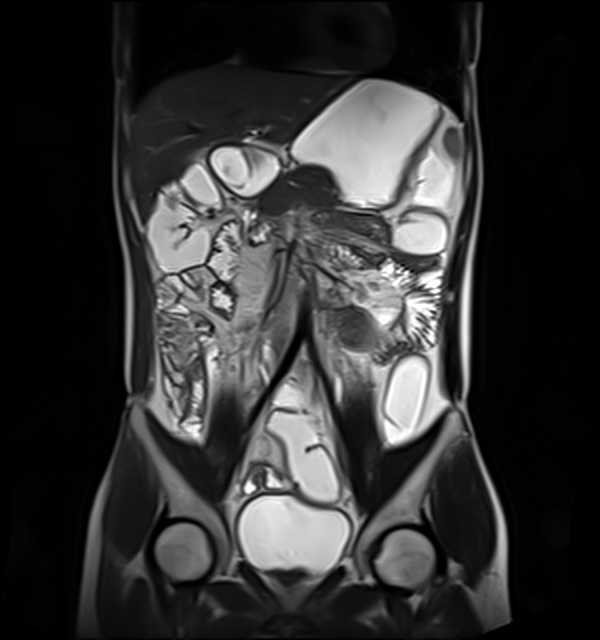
Coronal T2-weighted single-shot (HASTE) MR enterography.
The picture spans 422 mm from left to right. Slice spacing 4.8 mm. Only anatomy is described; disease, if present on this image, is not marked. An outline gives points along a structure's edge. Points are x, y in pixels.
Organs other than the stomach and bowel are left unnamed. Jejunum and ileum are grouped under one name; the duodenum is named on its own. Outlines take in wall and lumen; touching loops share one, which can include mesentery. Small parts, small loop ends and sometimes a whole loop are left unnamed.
Seen on this image: the stomach on both sides, the jejunum/ileum on both sides, the appendix on the right side, the ascending colon on the right side, the transverse colon on the right side, the descending colon on the left side and the sigmoid colon.
{"stomach": "outline (224, 142) (273, 150) (283, 160) (281, 175) (255, 199) (238, 199) (230, 195) (212, 177) (206, 165) (206, 152); outline (366, 74) (387, 76) (419, 86) (437, 96) (443, 106) (443, 117) (411, 168) (401, 199) (383, 211) (358, 211) (338, 205) (330, 176) (319, 167) (292, 163) (286, 153) (294, 134) (340, 88)", "jejunum/ileum": "outline (246, 208) (273, 222) (275, 231) (269, 243) (241, 248) (239, 271) (233, 280) (237, 303) (229, 321) (216, 315) (208, 307) (207, 299) (191, 304) (192, 310) (201, 312) (213, 322) (221, 348) (219, 375) (207, 384) (201, 437) (192, 439) (176, 427) (162, 395) (160, 374) (173, 380) (171, 383) (176, 388) (185, 388) (188, 376) (174, 367) (168, 357) (168, 348) (158, 345) (154, 284) (164, 274) (177, 274) (205, 264) (220, 226) (239, 216); outline (252, 462) (269, 462) (275, 466) (287, 478) (289, 487) (260, 489) (253, 495) (244, 495) (240, 491) (240, 484); outline (266, 340) (273, 346) (275, 361) (269, 383) (262, 383) (256, 377) (256, 362) (258, 350); outline (314, 212) (383, 214) (389, 222) (389, 245) (394, 252) (410, 256) (439, 254) (445, 275) (435, 347) (427, 351) (406, 351) (389, 365) (380, 367) (367, 357) (346, 353) (336, 345) (326, 329) (326, 302) (361, 306) (369, 310) (374, 320) (389, 324) (400, 313) (402, 300) (398, 290) (382, 279) (375, 269) (344, 271) (339, 276) (341, 281) (330, 281) (313, 267) (304, 273) (294, 254) (306, 232) (329, 230) (339, 234) (340, 238) (348, 237) (345, 229) (332, 229) (316, 223) (312, 219)", "appendix": "outline (162, 350) (171, 360) (173, 367) (180, 374) (185, 374) (187, 376) (187, 385) (185, 387) (176, 387) (172, 383) (174, 380) (164, 371) (162, 362) (160, 361) (160, 352)", "ascending colon": "outline (194, 162) (201, 162) (207, 168) (225, 198) (227, 209) (200, 215) (186, 203) (176, 180)", "transverse colon": "outline (174, 180) (185, 203) (196, 214) (205, 216) (216, 210) (231, 210) (233, 217) (224, 221) (215, 232) (205, 263) (177, 273) (162, 273) (150, 255) (144, 237) (144, 222) (154, 207) (154, 194)", "descending colon": "outline (412, 352) (423, 354) (431, 364) (423, 413) (417, 427) (403, 443) (388, 445) (382, 435) (382, 396) (386, 380) (394, 364); outline (428, 146) (435, 148) (455, 168) (455, 209) (449, 220) (449, 239) (445, 249) (437, 255) (410, 255) (396, 251) (390, 245) (390, 222) (412, 201) (420, 158)", "sigmoid colon": "outline (286, 380) (295, 380) (301, 388) (303, 407) (315, 416) (321, 443) (333, 458) (341, 482) (341, 499) (335, 505) (308, 505) (292, 493) (292, 484) (282, 473) (280, 450) (264, 433) (274, 392)"}